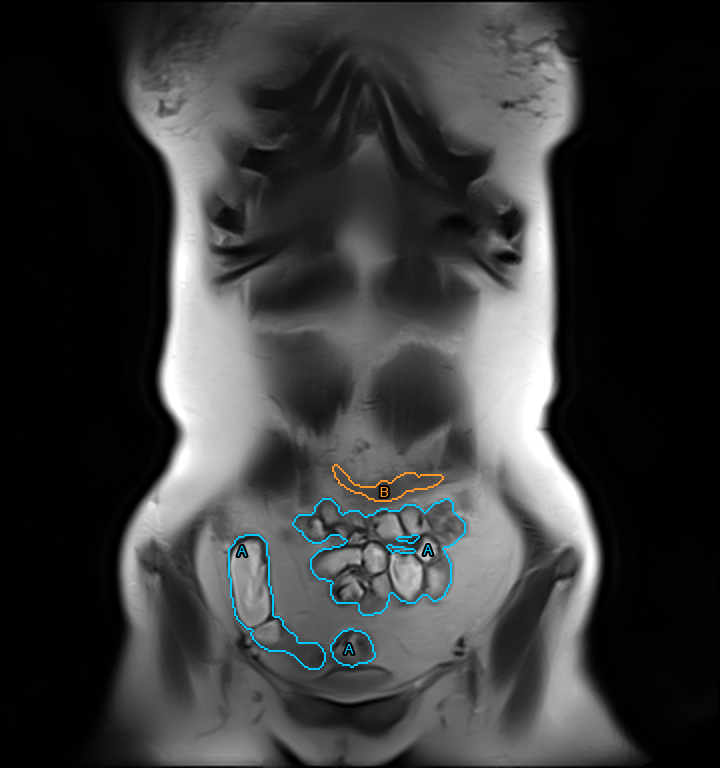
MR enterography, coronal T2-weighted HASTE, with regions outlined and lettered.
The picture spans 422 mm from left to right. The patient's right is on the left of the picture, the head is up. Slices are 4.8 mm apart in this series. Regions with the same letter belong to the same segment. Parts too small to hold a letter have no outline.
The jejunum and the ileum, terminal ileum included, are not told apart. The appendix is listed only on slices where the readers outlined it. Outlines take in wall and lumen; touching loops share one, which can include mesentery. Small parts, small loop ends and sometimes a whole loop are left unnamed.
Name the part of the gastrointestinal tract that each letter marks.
A: small bowel
B: transverse colon